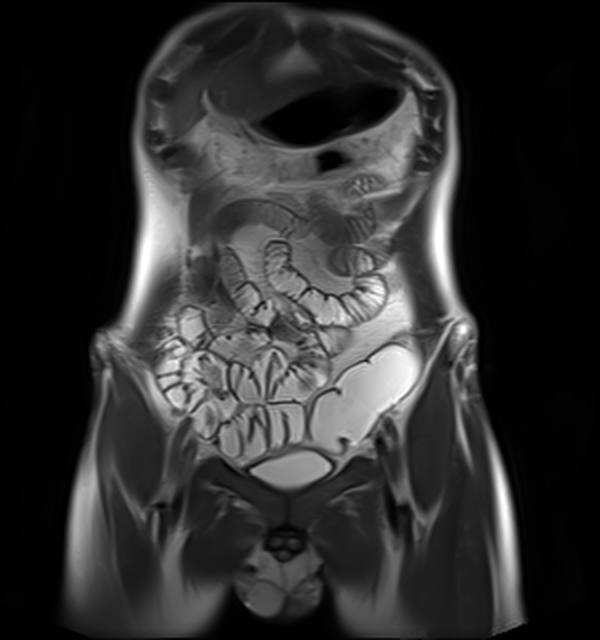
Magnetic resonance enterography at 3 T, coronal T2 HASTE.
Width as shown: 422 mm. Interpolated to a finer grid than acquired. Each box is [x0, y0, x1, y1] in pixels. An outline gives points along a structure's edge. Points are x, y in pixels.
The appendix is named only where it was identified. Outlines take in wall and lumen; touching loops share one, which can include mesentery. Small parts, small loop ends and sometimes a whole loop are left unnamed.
The slice passes through the stomach, the jejunum/ileum on both sides, the transverse colon on the left side, the descending colon on the left side and the sigmoid colon.
{"stomach": "outline 378,82 401,84 407,88 407,99 373,127 346,133 341,139 292,147 262,135 254,127 258,118 274,110 279,112 302,96 326,90 365,88", "jejunum/ileum": "outline 360,200 375,202 377,229 359,245 383,256 386,262 393,260 393,267 381,272 389,286 387,303 377,315 349,330 347,343 329,360 325,385 303,402 307,415 305,437 301,443 288,445 277,453 268,453 249,463 222,455 211,439 202,439 194,433 188,414 174,409 156,387 148,365 148,354 158,343 162,326 166,322 171,324 180,308 189,304 208,312 211,310 226,330 245,328 246,320 220,293 222,254 231,248 247,279 259,288 261,295 279,298 264,273 264,246 270,240 285,240 289,244 289,263 312,286 328,294 343,294 351,290 352,278 336,275 330,267 330,256 338,246 320,241 310,229 310,204 323,204 340,216 353,216; outline 240,200 277,202 305,218 307,223 287,237 269,223 242,225 229,234 226,243 214,227 214,216 226,206; box [344, 174, 385, 197]", "transverse colon": "box [316, 148, 351, 173]", "descending colon": "outline 396,334 415,336 423,346 423,369 419,381 401,397 372,365 371,357 362,359 387,344", "sigmoid colon": "box [306, 360, 399, 455]"}